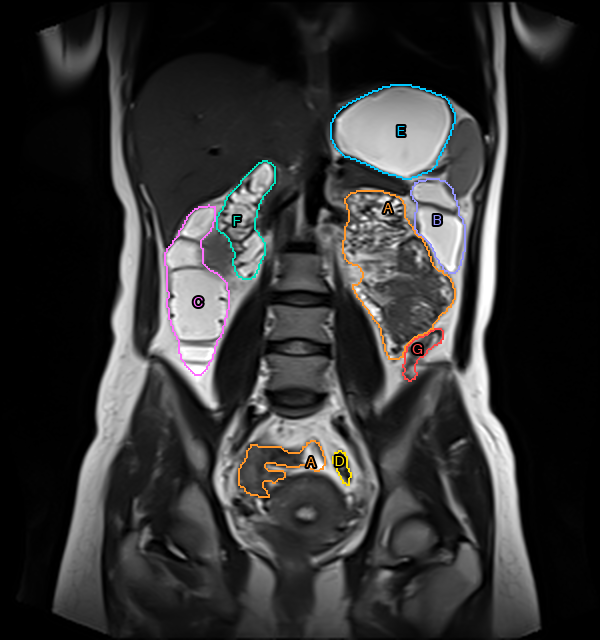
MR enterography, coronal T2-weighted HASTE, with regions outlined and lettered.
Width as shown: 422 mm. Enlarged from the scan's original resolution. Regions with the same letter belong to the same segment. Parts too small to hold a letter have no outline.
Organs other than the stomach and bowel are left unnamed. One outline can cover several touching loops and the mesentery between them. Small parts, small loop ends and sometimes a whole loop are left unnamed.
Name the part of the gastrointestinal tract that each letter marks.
A: small intestine
B: transverse colon
C: ascending colon
D: sigmoid colon
E: stomach
F: duodenum
G: descending colon